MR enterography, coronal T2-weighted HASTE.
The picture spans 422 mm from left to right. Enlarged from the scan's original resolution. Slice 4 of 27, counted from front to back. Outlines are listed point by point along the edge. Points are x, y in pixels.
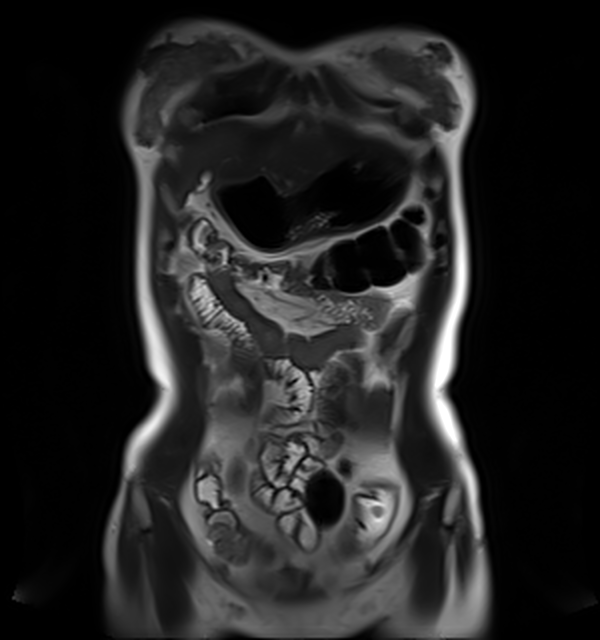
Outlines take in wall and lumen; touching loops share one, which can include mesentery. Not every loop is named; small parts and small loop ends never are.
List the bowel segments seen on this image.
Seen on this image: the stomach on both sides, the small intestine on both sides, the cecum on the right side, the transverse colon on both sides, the descending colon on the left side and the sigmoid colon.
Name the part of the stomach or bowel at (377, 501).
Descending colon.
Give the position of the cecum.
Outline 206,456 217,458 219,471 223,476 219,486 219,501 213,507 202,505 194,497 194,472 198,462.
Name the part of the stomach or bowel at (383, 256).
Transverse colon.
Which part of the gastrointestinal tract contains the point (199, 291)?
Small intestine.